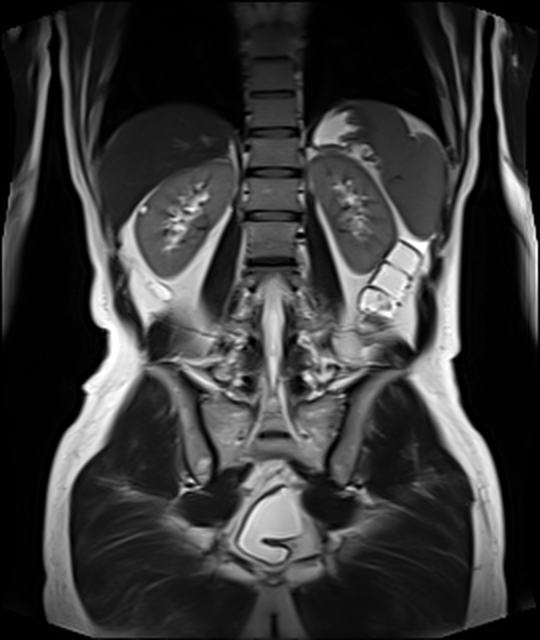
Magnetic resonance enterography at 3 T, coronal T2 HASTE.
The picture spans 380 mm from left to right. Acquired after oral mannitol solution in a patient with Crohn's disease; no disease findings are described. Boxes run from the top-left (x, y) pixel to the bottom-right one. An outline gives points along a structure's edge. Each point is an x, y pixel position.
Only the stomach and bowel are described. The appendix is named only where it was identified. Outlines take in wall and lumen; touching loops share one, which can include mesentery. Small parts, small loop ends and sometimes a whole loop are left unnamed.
Seen on this image: the stomach on the patient's left, the descending colon on the patient's left and the rectum.
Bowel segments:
- Stomach: box (310, 108) to (361, 149)
- Descending colon: outline 400,236 427,242 423,261 393,319 379,331 360,333 356,327 356,296
- Rectum: box (234, 484) to (307, 565)